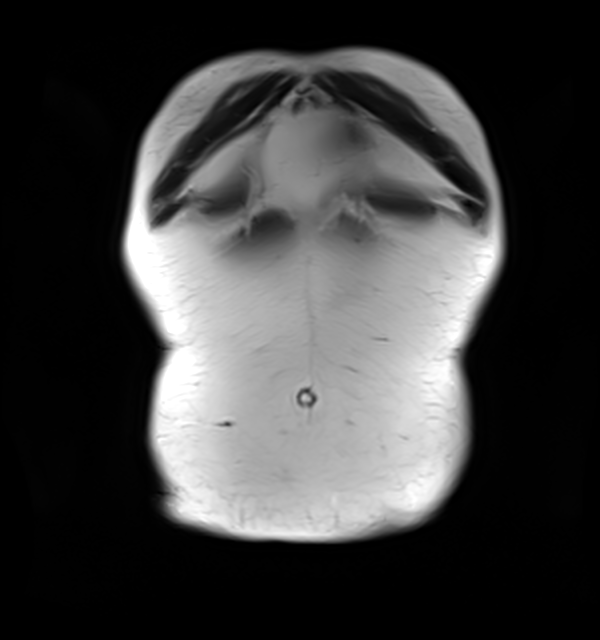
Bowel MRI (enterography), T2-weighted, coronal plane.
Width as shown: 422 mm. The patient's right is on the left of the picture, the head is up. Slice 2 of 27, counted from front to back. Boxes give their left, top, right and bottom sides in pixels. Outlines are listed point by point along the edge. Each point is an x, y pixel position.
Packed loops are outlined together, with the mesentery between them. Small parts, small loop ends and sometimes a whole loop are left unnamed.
None of the segments from stomach to rectum is seen here.